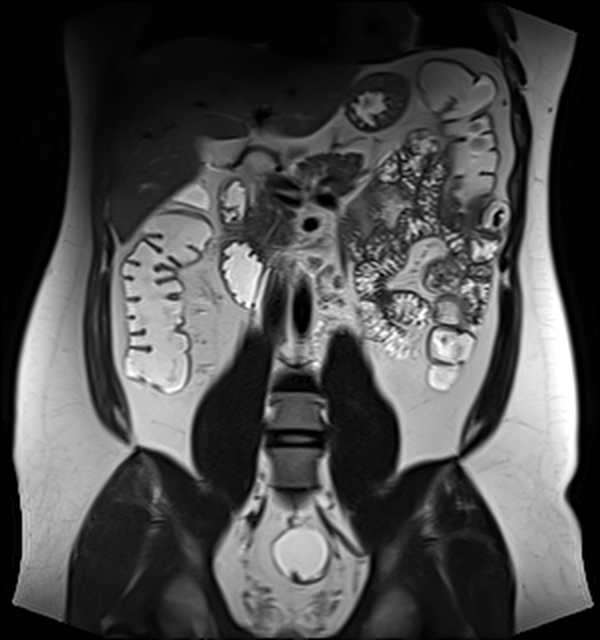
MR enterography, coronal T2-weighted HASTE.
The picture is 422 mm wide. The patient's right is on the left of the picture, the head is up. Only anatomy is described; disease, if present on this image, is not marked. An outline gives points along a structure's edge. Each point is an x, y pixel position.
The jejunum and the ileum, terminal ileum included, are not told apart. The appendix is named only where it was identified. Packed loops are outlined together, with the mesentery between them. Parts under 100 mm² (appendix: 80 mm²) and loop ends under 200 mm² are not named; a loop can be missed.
Seen on this image: the stomach to the left of the midline, the duodenum on both sides of the midline, the small intestine to the left of the midline, the ascending colon to the right of the midline, the transverse colon to the left of the midline, the descending colon to the left of the midline and the sigmoid colon.
{"stomach": "outline 384,70 397,72 407,78 407,107 403,115 389,127 373,133 360,131 346,117 348,94 362,76", "duodenum": "outline 234,176 243,178 249,186 249,207 237,233 255,248 266,264 283,270 283,277 269,286 259,311 250,311 234,303 218,273 218,254 226,232 218,217 216,194 220,184; outline 342,216 351,216 355,224 355,233 347,240 347,245 341,252 340,263 340,226 338,222", "small intestine": "outline 414,128 429,128 445,142 449,195 460,206 485,206 495,198 507,204 509,219 501,236 499,251 491,262 491,293 483,321 475,327 466,321 461,297 453,293 430,293 422,285 426,264 445,256 448,251 446,244 437,237 426,237 409,248 405,267 390,277 385,285 390,290 413,290 433,302 433,323 423,329 408,327 411,355 394,359 381,345 366,339 362,333 362,324 356,313 358,294 354,289 354,262 360,259 360,242 354,235 356,224 346,213 346,208 372,179 376,162 384,154 399,148, excluding the area inside outline 388,200 399,200 407,204 399,210 393,225 388,225 382,217", "ascending colon": "outline 192,182 201,184 209,194 211,205 207,217 213,226 213,237 193,265 182,267 177,272 183,282 183,329 191,340 191,379 179,393 164,395 130,381 122,371 128,332 118,268 138,241 144,222", "transverse colon": "outline 428,58 453,58 474,70 491,74 497,82 497,95 489,109 464,109 452,101 447,109 434,115 424,105 420,88 416,85 416,70", "descending colon": "outline 444,294 461,298 465,327 475,336 475,347 455,383 447,391 436,391 426,383 426,370 430,365 426,357 426,336 436,325 436,300; outline 452,102 464,110 487,110 493,116 501,159 493,199 485,205 460,205 450,195 450,166 446,157 448,140 440,133 436,116 447,110", "sigmoid colon": "outline 300,524 323,532 331,546 331,563 325,577 309,585 294,583 282,575 270,553 270,544 280,532"}